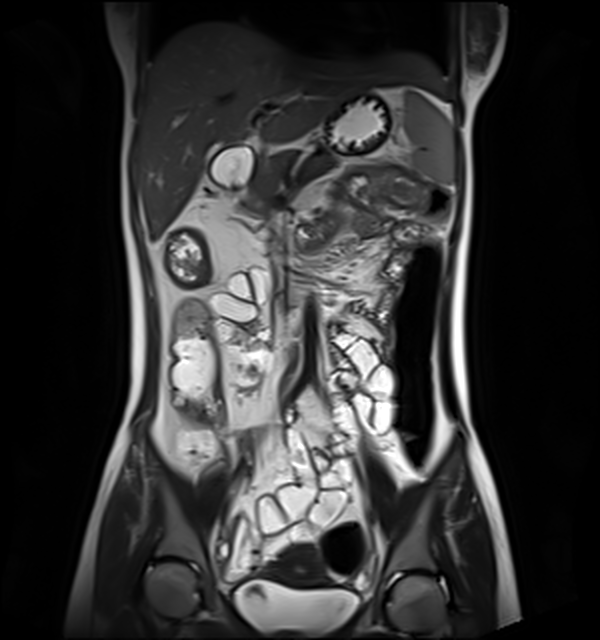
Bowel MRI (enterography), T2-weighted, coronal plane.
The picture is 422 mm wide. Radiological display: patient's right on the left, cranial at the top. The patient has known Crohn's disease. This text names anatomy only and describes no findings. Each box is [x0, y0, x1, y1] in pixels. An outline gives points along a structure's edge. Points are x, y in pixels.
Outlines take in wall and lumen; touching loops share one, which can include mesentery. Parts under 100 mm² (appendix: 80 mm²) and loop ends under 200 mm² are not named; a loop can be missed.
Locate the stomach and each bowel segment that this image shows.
Seen on this image: the stomach, the duodenum, the small intestine on both sides, the ascending colon on the right side, the transverse colon on both sides, the descending colon on the left side and the sigmoid colon.
The stomach is seen at box [324, 94, 391, 155].
The duodenum lies in 2 separate regions: box [206, 144, 257, 191]; box [296, 214, 335, 251].
The small intestine lies in 3 separate regions: box [174, 402, 225, 469]; box [208, 266, 273, 375]; outline 384,166 393,166 425,186 417,202 417,211 422,220 435,224 435,237 413,250 391,312 393,347 389,363 397,374 393,394 395,417 389,422 391,431 381,437 367,431 359,434 353,456 355,477 349,488 351,499 341,515 324,527 313,543 290,543 273,559 256,563 247,575 228,583 222,577 222,570 228,559 234,512 247,512 251,529 255,530 256,500 262,494 271,494 292,477 290,454 284,443 284,410 297,410 293,425 308,446 321,448 334,429 326,385 328,374 334,369 330,363 326,324 330,320 339,320 356,336 373,338 378,335 367,319 346,313 344,306 358,298 363,298 370,306 378,301 384,287 378,279 378,270 386,257 382,249 384,240 372,239 363,251 340,253 329,265 320,264 330,246 342,236 354,233 346,219 354,210 347,201 330,193 332,182 348,174 369,172.
Ascending colon: box [168, 298, 223, 421].
The transverse colon lies in 2 separate regions: box [164, 224, 211, 289]; box [418, 184, 451, 223].
Descending colon: box [390, 242, 443, 467].
Sigmoid colon: box [320, 520, 369, 577].